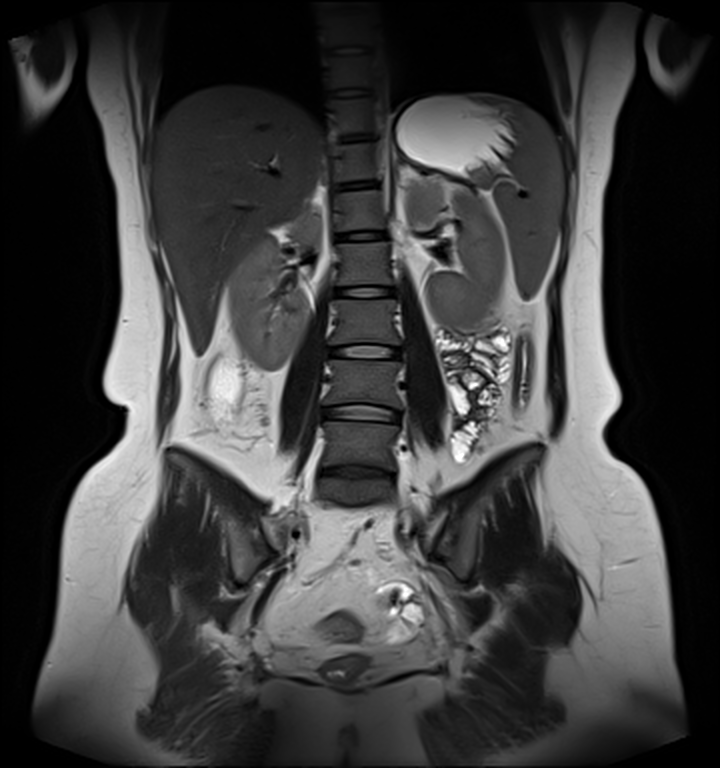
Magnetic resonance enterography at 3 T, coronal T2 HASTE.
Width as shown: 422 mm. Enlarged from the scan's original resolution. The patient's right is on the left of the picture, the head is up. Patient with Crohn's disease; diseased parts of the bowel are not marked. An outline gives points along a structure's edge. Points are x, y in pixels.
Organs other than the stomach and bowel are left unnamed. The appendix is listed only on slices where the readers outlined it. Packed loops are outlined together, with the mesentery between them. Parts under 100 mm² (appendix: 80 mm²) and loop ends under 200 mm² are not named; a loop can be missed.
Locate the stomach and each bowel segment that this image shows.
This slice shows the stomach on the patient's left, the small bowel, the ascending colon on the patient's right, the descending colon on the patient's left, the sigmoid colon and the rectum.
Stomach: outline (440, 88) (472, 94) (497, 90) (515, 106) (509, 117) (517, 132) (517, 145) (507, 160) (509, 173) (496, 177) (487, 189) (478, 189) (453, 175) (410, 165) (392, 145) (390, 120) (398, 108).
Small bowel, 2 separate parts: outline (390, 580) (409, 582) (415, 586) (413, 601) (423, 602) (425, 623) (411, 643) (386, 645) (386, 628) (392, 619) (386, 615) (390, 594) (376, 595) (374, 590); outline (498, 324) (511, 334) (513, 375) (503, 386) (503, 407) (475, 442) (469, 461) (458, 465) (448, 453) (454, 412) (448, 386) (442, 381) (434, 336) (440, 326) (481, 332).
The ascending colon occupies outline (218, 352) (235, 358) (245, 370) (243, 403) (239, 413) (227, 425) (218, 425) (210, 419) (204, 399) (204, 376) (210, 360).
Descending colon: outline (520, 322) (529, 326) (533, 338) (533, 393) (527, 409) (519, 419) (514, 419) (510, 415) (510, 406) (518, 343) (516, 326).
Sigmoid colon: outline (332, 610) (351, 610) (363, 622) (361, 643) (334, 643) (314, 629) (314, 624).
The rectum occupies outline (352, 652) (363, 652) (371, 658) (367, 669) (355, 681) (330, 683) (316, 673) (324, 660).